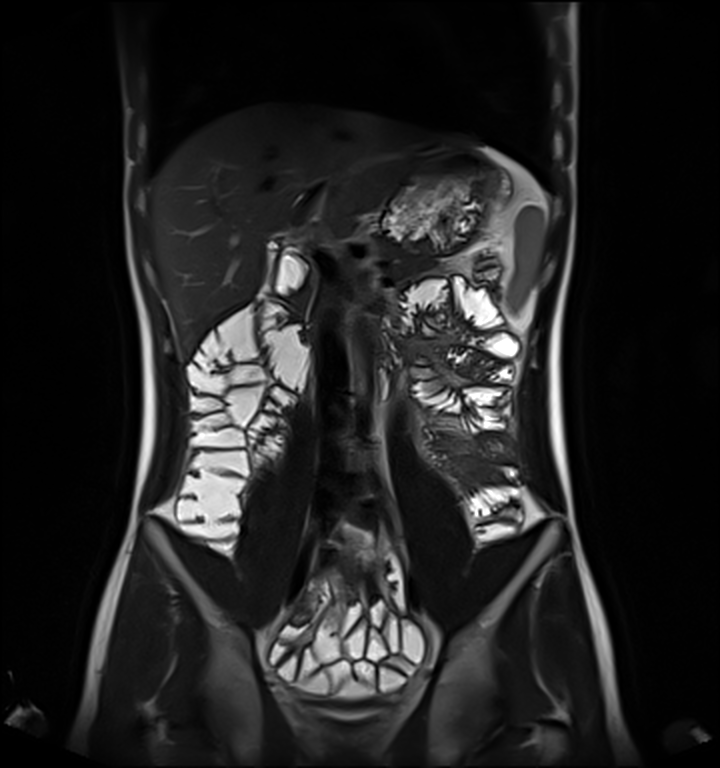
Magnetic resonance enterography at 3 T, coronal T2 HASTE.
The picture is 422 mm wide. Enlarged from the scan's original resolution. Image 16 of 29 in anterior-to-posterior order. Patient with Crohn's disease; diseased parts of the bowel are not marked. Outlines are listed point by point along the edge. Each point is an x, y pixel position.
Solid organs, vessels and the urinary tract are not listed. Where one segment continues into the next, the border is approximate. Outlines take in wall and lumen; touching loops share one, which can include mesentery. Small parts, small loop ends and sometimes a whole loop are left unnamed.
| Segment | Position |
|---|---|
| stomach | outline 472,152 489,162 487,175 479,184 487,204 487,223 475,241 453,257 436,257 412,255 401,241 382,235 378,218 386,202 414,174 |
| duodenum | outline 288,246 293,246 311,264 305,287 293,298 293,313 305,324 307,339 313,346 313,371 305,395 284,389 264,369 254,341 250,309 270,291 274,258; outline 404,286 395,298 395,307 401,314 401,329 407,339 397,344 399,369 393,374 389,393 380,399 376,395 374,379 374,372 382,365 376,359 380,337 378,320 390,311 396,292 |
| small intestine (jejunum and ileum) | outline 268,384 281,386 299,401 287,412 287,443 283,453 267,465 254,467 246,428 258,413; outline 390,550 397,552 403,562 407,613 427,636 427,655 417,673 395,693 357,701 316,697 284,683 268,665 266,652 278,628 306,601 308,584 314,578 329,580 335,594 331,609 339,616 350,600 366,597 368,580 350,579 344,571 344,560 357,558 387,600 384,554; outline 450,274 463,274 474,288 480,284 489,286 507,327 521,344 515,360 513,417 509,424 521,478 519,495 485,519 470,515 456,480 432,461 422,431 433,422 461,434 458,420 430,417 410,397 406,372 400,369 400,354 405,356 412,350 431,354 432,348 444,340 406,337 402,314 396,307 398,294 424,276, not counting the area inside outline 436,360 442,366 445,366 450,372 453,372 456,376 459,376 465,383 462,383 461,385 452,385 451,383 448,383 444,377 444,374 440,371 |
| cecum | outline 180,522 237,522 237,539 233,549 224,555 204,545 201,539 184,533 178,525 |
| ascending colon | outline 248,306 257,361 225,368 227,391 223,396 229,419 245,432 251,458 251,477 241,498 241,521 178,523 174,500 188,461 184,362 206,330 |
| transverse colon | outline 252,362 259,362 267,379 259,409 249,425 242,429 230,419 226,409 226,368; outline 490,164 497,166 499,179 495,195 486,197 480,191 480,184 486,179 |
| descending colon | outline 486,250 497,252 503,264 497,299 489,285 478,285 472,279 474,258 |
| sigmoid colon | outline 512,498 519,500 525,512 519,531 491,543 476,543 472,533 474,526 507,506 |